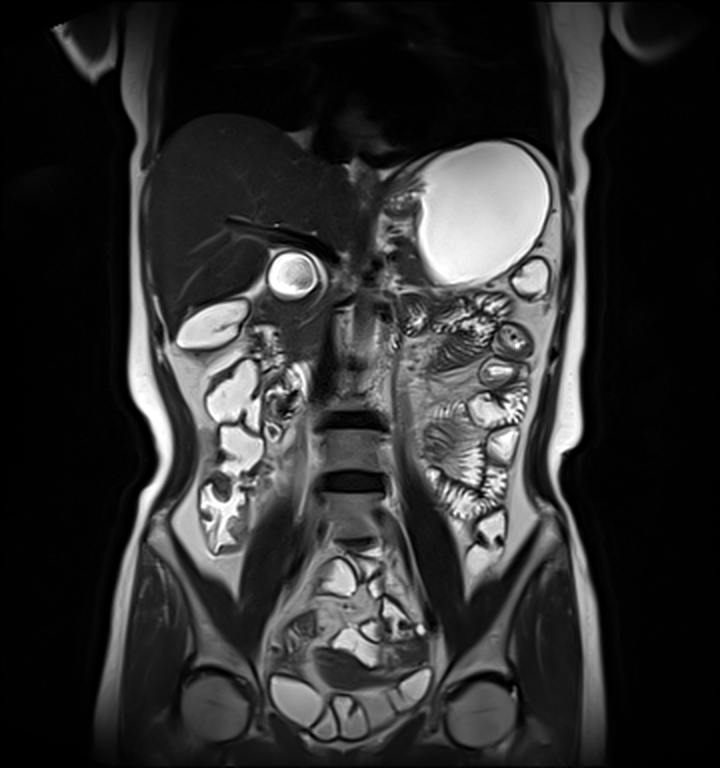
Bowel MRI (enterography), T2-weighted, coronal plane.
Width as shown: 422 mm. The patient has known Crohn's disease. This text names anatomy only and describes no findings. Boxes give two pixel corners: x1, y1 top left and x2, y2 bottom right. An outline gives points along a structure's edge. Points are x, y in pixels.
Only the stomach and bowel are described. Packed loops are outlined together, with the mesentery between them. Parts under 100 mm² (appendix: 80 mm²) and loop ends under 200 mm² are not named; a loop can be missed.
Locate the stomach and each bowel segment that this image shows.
The stomach lies at box x1=404 y1=138 x2=551 y2=291.
The duodenum appears in 3 parts: outline 250,320 275,322 281,330 285,355 305,356 313,366 309,397 297,419 276,419 268,400 262,397 254,358 246,355 248,346 244,343; box x1=264 y1=248 x2=319 y2=301; box x1=370 y1=302 x2=403 y2=373.
The jejunum/ileum appears in 4 parts: outline 308,610 317,612 317,637 297,660 297,677 319,688 324,698 334,694 375,696 420,666 433,666 423,699 387,733 380,733 367,743 334,741 324,745 274,707 266,683 278,667 278,654 272,644 283,642 288,624; box x1=310 y1=546 x2=385 y2=601; box x1=328 y1=618 x2=381 y2=669; box x1=390 y1=286 x2=533 y2=521.
Cecum: box x1=196 y1=472 x2=251 y2=555.
Ascending colon, 2 separate parts: box x1=174 y1=294 x2=251 y2=353; outline 218,422 243,424 248,432 259,434 267,442 265,461 253,477 216,471 205,481 198,479 204,462 214,459 212,424.
The transverse colon appears in 2 parts: outline 240,342 245,344 245,355 253,358 261,397 267,400 271,415 282,422 291,420 277,443 248,431 243,423 214,421 202,411 200,378 208,371 204,367 206,356; box x1=508 y1=254 x2=551 y2=305.
Descending colon: box x1=464 y1=506 x2=509 y2=573.
The sigmoid colon occupies box x1=378 y1=592 x2=419 y2=645.